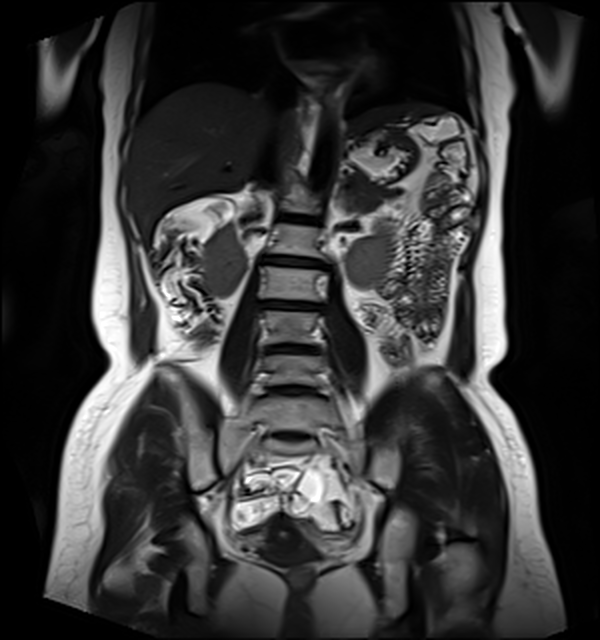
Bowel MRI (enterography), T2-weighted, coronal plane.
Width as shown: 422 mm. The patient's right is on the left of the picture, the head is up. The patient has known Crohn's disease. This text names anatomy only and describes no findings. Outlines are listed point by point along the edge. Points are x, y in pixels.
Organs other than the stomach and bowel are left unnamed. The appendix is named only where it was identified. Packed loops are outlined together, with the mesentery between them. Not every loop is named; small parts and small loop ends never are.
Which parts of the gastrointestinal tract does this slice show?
Seen on this image: the stomach on the patient's left, the small intestine on both sides of the midline, the cecum on the patient's right, the ascending colon on the patient's right, the transverse colon on the patient's left, the descending colon on the patient's left and the sigmoid colon on the patient's left.
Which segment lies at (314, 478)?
Small intestine.
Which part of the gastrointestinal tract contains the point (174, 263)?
Ascending colon.
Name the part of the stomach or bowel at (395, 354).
Descending colon.
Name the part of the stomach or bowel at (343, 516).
Sigmoid colon.
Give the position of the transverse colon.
Outline 440,116 457,118 463,126 463,135 449,143 430,145 418,135 418,126.